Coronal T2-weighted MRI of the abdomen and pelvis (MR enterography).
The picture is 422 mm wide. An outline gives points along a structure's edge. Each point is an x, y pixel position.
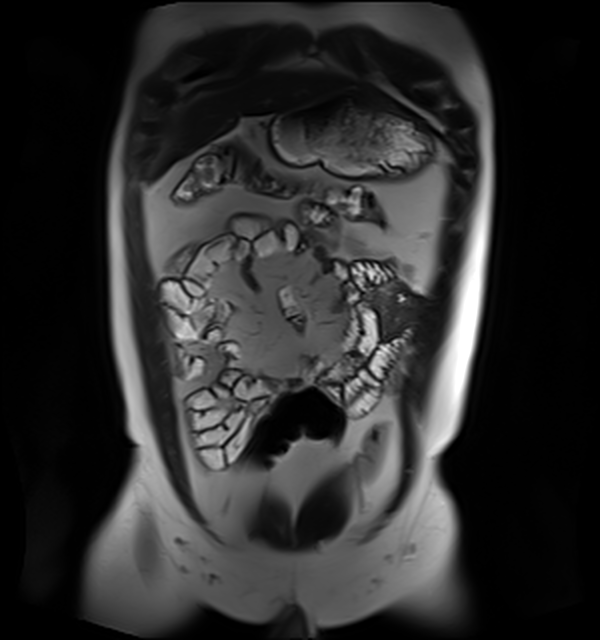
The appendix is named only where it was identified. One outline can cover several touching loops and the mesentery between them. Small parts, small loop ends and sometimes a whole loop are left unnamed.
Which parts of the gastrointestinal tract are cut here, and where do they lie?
The slice passes through the stomach, the jejunum/ileum on both sides of the midline, the transverse colon on both sides of the midline and the sigmoid colon on both sides of the midline.
Stomach: outline 334,98 349,98 370,110 397,112 417,120 433,138 433,159 419,173 407,179 348,181 328,173 319,165 288,167 268,153 268,128 278,114.
Jejunum/ileum, 2 separate parts: outline 302,200 311,200 337,212 341,216 343,239 349,234 352,240 363,242 370,252 377,254 370,260 393,258 397,262 397,277 402,282 408,281 402,266 411,264 415,277 409,287 423,298 423,309 413,337 399,356 397,373 385,384 373,411 354,419 313,383 295,389 280,389 255,418 257,425 245,453 233,465 212,471 196,457 184,419 182,400 186,394 209,386 226,365 226,360 213,345 201,341 184,343 188,354 205,360 205,371 191,381 176,377 172,338 158,303 158,282 170,275 162,271 162,266 190,242 197,240 203,244 227,232 230,216 238,212 261,212 272,224 291,220 305,230 306,226 296,213 296,206, minus the area inside outline 342,240 345,242 345,247 351,250 349,253 359,259 346,261 341,257 330,257 330,254 335,254 342,247, outline 310,248 321,273 333,276 339,282 341,297 334,297 329,309 334,314 344,306 347,310 347,325 341,340 343,355 331,363 319,355 300,355 297,375 283,379 246,373 242,369 240,342 226,339 224,333 224,326 236,313 236,306 225,297 208,295 214,274 233,260 239,264 239,275 245,285 257,294 260,284 252,271 254,258 267,258 278,250 299,256 and outline 222,400 233,400 241,405 239,407 218,407 216,404; outline 282,286 289,286 293,290 297,305 305,314 305,331 301,335 294,331 280,311 276,294.
The transverse colon occupies outline 234,136 241,138 270,172 301,176 322,186 361,184 375,194 385,212 387,225 380,227 369,221 348,221 339,211 301,195 276,199 252,193 241,183 233,181 200,197 193,205 174,205 170,192 192,160 214,144.
The sigmoid colon appears in 2 parts: outline 304,386 315,386 345,412 345,435 341,445 338,447 331,439 310,439 300,435 289,442 283,455 273,458 269,469 238,471 238,460 246,453 258,418 268,409 276,394 301,390; outline 384,420 391,420 393,427 387,434 387,453 379,471 367,483 352,483 350,462 360,453 362,436 370,431 372,424.